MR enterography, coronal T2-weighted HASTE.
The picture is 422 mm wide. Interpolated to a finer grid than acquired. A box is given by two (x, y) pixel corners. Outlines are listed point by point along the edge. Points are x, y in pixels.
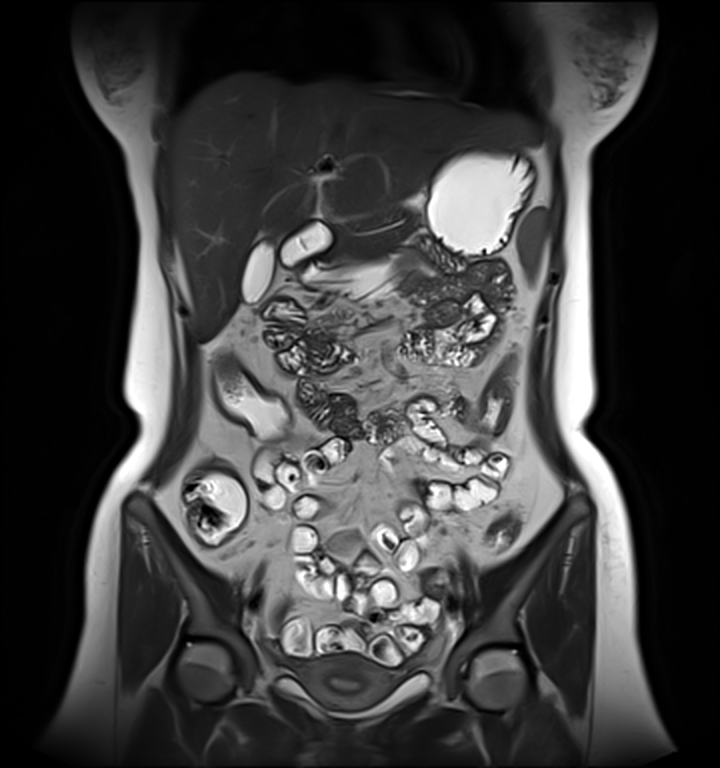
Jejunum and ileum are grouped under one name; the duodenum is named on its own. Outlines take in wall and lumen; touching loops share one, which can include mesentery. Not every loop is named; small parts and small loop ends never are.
Seen on this image: the stomach on both sides, the duodenum, the small bowel on both sides, the cecum on the right side, the ascending colon on the right side, the transverse colon on both sides and the sigmoid colon on the left side.
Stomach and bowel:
- Stomach: outline (404, 244) (413, 244) (431, 260) (437, 266) (437, 277) (408, 271) (397, 286) (403, 297) (389, 303) (362, 305) (349, 297) (308, 291) (294, 275) (300, 264) (311, 264) (320, 258) (369, 258); box (422, 146)-(537, 257)
- Duodenum: box (276, 218)-(335, 269)
- Small bowel: outline (272, 296) (301, 302) (310, 316) (324, 306) (353, 308) (371, 316) (365, 325) (348, 321) (343, 327) (325, 330) (359, 361) (333, 377) (315, 380) (324, 392) (347, 394) (357, 404) (358, 420) (378, 408) (403, 412) (404, 400) (414, 392) (431, 394) (442, 404) (447, 404) (452, 396) (461, 396) (467, 404) (461, 423) (431, 412) (447, 439) (452, 444) (467, 444) (485, 436) (490, 450) (511, 456) (511, 469) (499, 482) (501, 495) (495, 501) (465, 513) (447, 509) (431, 512) (429, 547) (421, 550) (421, 561) (413, 571) (400, 571) (394, 565) (392, 556) (370, 539) (372, 528) (385, 520) (402, 531) (394, 512) (400, 500) (422, 503) (414, 483) (416, 478) (463, 484) (468, 476) (480, 471) (479, 467) (462, 465) (457, 471) (444, 471) (437, 465) (422, 465) (419, 459) (398, 451) (388, 471) (378, 461) (380, 448) (364, 439) (317, 485) (302, 481) (290, 491) (279, 511) (272, 511) (252, 491) (250, 462) (260, 446) (271, 446) (276, 452) (293, 456) (332, 437) (331, 433) (316, 429) (302, 413) (296, 399) (296, 376) (282, 371) (274, 363) (274, 350) (260, 341) (260, 330) (266, 324) (258, 317) (258, 308); outline (300, 524) (313, 526) (322, 540) (338, 528) (357, 528) (363, 541) (383, 560) (381, 575) (389, 576) (399, 586) (397, 601) (388, 608) (395, 608) (404, 600) (417, 602) (422, 592) (441, 602) (441, 613) (431, 626) (429, 641) (401, 669) (382, 669) (361, 653) (308, 659) (286, 655) (280, 649) (278, 632) (296, 614) (305, 614) (316, 626) (366, 619) (344, 611) (337, 601) (312, 599) (298, 587) (294, 579) (296, 562) (288, 549) (288, 540); box (292, 494)-(325, 521); outline (420, 234) (431, 236) (468, 264) (480, 258) (501, 258) (509, 266) (515, 293) (497, 318) (505, 324) (505, 333) (493, 355) (477, 367) (416, 361) (396, 349) (400, 334) (419, 326) (424, 311) (412, 307) (398, 291) (402, 278) (413, 272) (435, 280) (440, 273) (438, 266) (414, 245)
- Cecum: box (186, 514)-(247, 547)
- Ascending colon: box (180, 456)-(249, 515)
- Transverse colon: box (210, 352)-(295, 443); box (476, 350)-(519, 437)
- Sigmoid colon: box (418, 566)-(451, 599); box (486, 512)-(521, 551)